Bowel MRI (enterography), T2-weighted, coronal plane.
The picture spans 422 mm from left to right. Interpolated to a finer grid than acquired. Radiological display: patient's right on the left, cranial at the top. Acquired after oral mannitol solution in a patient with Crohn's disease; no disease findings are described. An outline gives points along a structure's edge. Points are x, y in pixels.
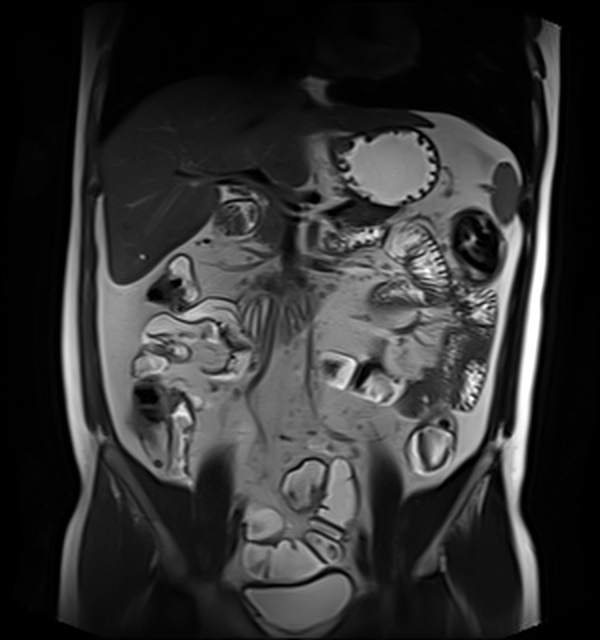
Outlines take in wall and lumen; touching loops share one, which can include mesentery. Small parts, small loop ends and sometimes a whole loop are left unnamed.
Seen on this image: the stomach on both sides of the midline, the duodenum on both sides of the midline, the jejunum/ileum on both sides of the midline, the cecum to the right of the midline, the ascending colon to the right of the midline, the transverse colon to the right of the midline, the descending colon to the left of the midline and the sigmoid colon.
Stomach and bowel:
- Stomach: outline 220,206 239,218 243,235 224,235 214,225; outline 388,126 413,126 421,130 431,138 439,154 439,177 433,189 423,199 401,207 376,205 352,193 342,183 328,155 336,138
- Duodenum: outline 240,196 251,196 261,206 261,219 257,227 245,235 242,233 240,218 222,205 226,200; outline 310,286 317,286 325,295 315,315 299,331 267,343 250,339 242,325 244,300 260,294 276,300 289,300; outline 342,226 367,226 367,229 357,249 345,255 330,255 326,253 322,243 324,234 335,232
- Jejunum/ileum: outline 212,296 227,298 241,306 241,325 255,350 255,365 235,381 222,381 212,374 226,363 228,348 223,343 212,345 203,339 194,339 189,342 189,361 172,363 159,379 134,379 130,364 140,349 140,332 146,320 158,312 169,312 170,308 178,312 187,310; outline 168,388 179,388 190,398 201,400 201,407 195,412 195,427 187,452 191,474 189,485 172,479 166,471 166,428 163,425 155,428 157,443 151,449 146,449 130,423 133,412 148,426 163,424 172,413 172,392; outline 334,458 345,458 351,464 359,494 357,515 341,542 341,559 301,581 278,583 252,579 240,561 244,545 244,512 260,506 275,508 285,522 281,535 299,538 308,529 308,522 326,493 330,462; outline 400,220 423,222 441,246 443,257 456,276 463,274 472,282 487,284 497,294 497,319 487,373 481,393 469,411 434,407 419,417 404,417 396,411 408,382 419,378 422,368 433,366 438,361 442,334 454,321 447,307 382,309 370,305 368,296 376,284 403,280 408,277 408,272 381,247 360,246 370,224 391,224
- Cecum: outline 132,380 161,380 171,392 171,413 163,423 148,425 130,409 132,392 128,384
- Ascending colon: outline 192,276 195,276 199,284 201,297 191,307 178,311 167,305 146,301 146,290 156,280 164,286 171,286 185,282
- Transverse colon: outline 178,252 187,254 193,260 193,275 185,281 164,285 158,278 164,271 166,262
- Descending colon: outline 464,208 485,210 505,240 501,269 487,283 468,279 452,251 452,216
- Sigmoid colon: outline 308,456 317,456 327,462 329,477 321,501 298,513 290,509 282,497 280,480 290,468; outline 318,348 337,348 346,356 353,354 356,358 371,354 385,366 388,374 401,374 405,378 401,399 397,403 374,403 359,393 338,391 318,381 308,371 308,358, not counting the area inside outline 324,362 331,362 334,366 337,366 339,369 337,371 332,371 331,369 328,369 327,367 324,367 322,365; outline 434,408 445,408 453,414 457,422 455,449 439,469 416,475 408,467 404,444 408,434